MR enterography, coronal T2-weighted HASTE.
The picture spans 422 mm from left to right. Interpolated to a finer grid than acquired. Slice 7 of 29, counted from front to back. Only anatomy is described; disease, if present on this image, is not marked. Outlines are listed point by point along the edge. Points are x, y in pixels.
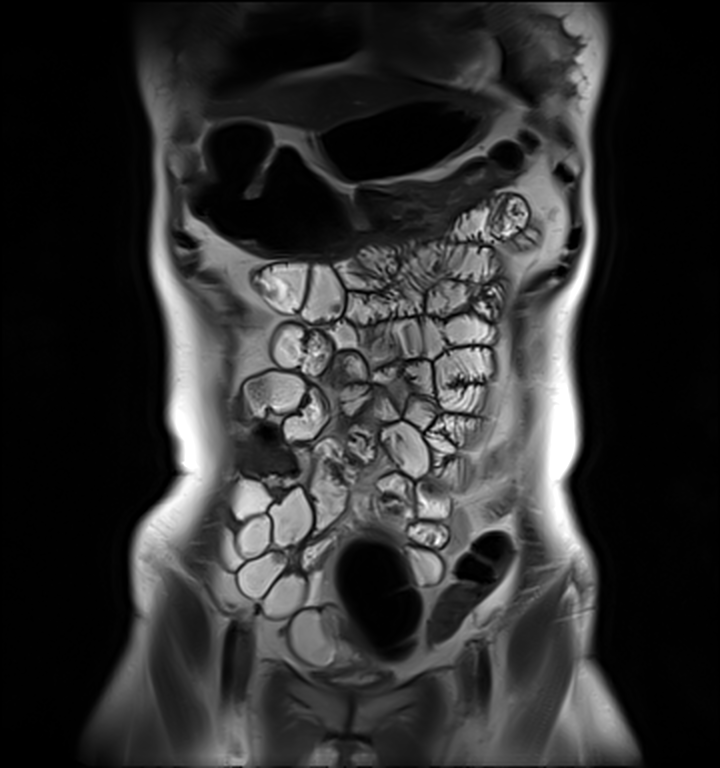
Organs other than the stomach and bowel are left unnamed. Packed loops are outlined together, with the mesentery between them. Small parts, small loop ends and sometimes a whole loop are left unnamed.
This slice shows the stomach, the small intestine on both sides, the transverse colon on both sides and the sigmoid colon.
{"stomach": "outline 436,86 479,92 495,102 497,111 491,129 473,147 427,171 355,183 340,181 322,165 316,143 320,132 354,114 411,98", "small intestine": "outline 500,192 517,192 527,200 531,217 539,224 543,237 531,251 512,251 503,243 497,244 509,287 497,324 497,375 489,382 485,404 487,433 475,447 461,450 462,456 480,470 487,468 487,473 467,491 451,494 455,507 467,516 469,531 461,541 454,539 441,552 445,575 431,587 414,583 402,553 406,540 401,535 379,523 344,531 321,564 323,595 345,612 347,637 355,642 359,657 349,665 327,669 306,665 286,645 282,635 286,622 266,619 258,604 238,591 234,576 220,565 218,555 220,536 228,523 230,488 238,477 234,444 238,434 252,433 252,424 245,419 232,421 230,410 242,380 274,365 268,355 272,330 294,317 274,311 252,287 250,274 278,260 333,264 348,254 355,256 374,246 415,244 453,230 472,208, minus the area inside outline 314,380 327,384 337,392 337,413 339,414 339,423 341,424 341,437 337,435 322,435 326,426 330,423 330,402 324,390 and outline 370,466 383,468 373,482 373,491 368,493 354,489 360,474", "transverse colon": "outline 232,120 253,120 269,126 276,146 295,146 320,176 350,196 364,184 443,180 466,160 485,156 496,142 517,142 524,130 535,134 537,149 533,157 525,160 515,181 504,185 495,197 472,207 449,231 407,245 366,247 355,255 346,253 327,263 282,261 277,257 258,257 220,237 196,215 186,195 186,176 208,175 202,155 206,132 216,124", "sigmoid colon": "outline 358,536 391,542 405,556 413,583 421,594 423,613 415,634 417,645 403,661 380,661 362,645 336,593 334,566 338,554 346,542; outline 488,530 503,530 509,534 515,548 513,559 497,587 463,618 447,639 438,641 430,649 426,626 432,621 440,594 456,581 456,560"}